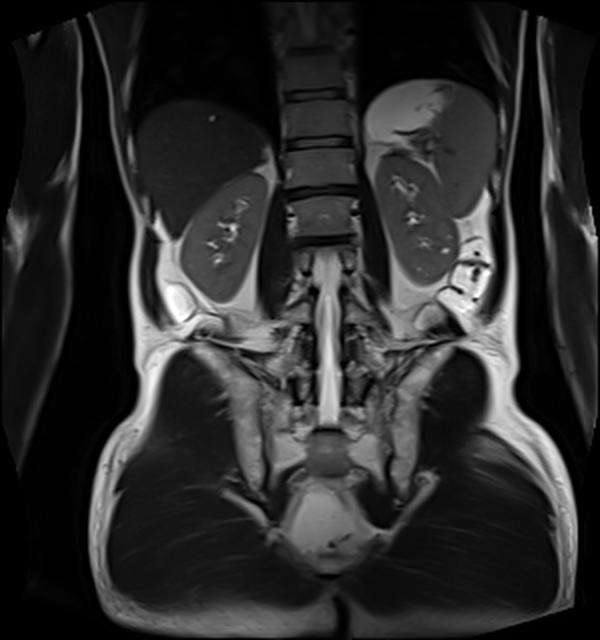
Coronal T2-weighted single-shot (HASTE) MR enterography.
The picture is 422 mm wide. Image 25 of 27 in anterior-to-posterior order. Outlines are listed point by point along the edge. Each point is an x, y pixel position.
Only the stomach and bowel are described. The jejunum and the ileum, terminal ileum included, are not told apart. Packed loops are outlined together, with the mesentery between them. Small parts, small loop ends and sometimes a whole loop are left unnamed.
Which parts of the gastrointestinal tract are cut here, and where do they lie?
The stomach is seen at outline 412,78 439,82 447,94 445,111 431,129 416,133 407,145 368,141 362,127 362,114 368,102 386,86.
The cecum is seen at outline 196,310 223,310 231,318 231,327 225,333 204,329 189,337 182,337 176,331 176,324 186,314.
The ascending colon occupies outline 170,280 179,280 199,298 199,305 203,308 186,313 175,325 170,321 160,295 160,282.
The descending colon lies at outline 472,228 485,230 491,244 493,273 487,291 473,313 448,317 429,329 416,329 412,325 416,308 446,283 462,234.
The rectum is seen at outline 318,482 341,492 357,510 357,525 341,553 333,557 306,559 288,543 286,522 302,490.